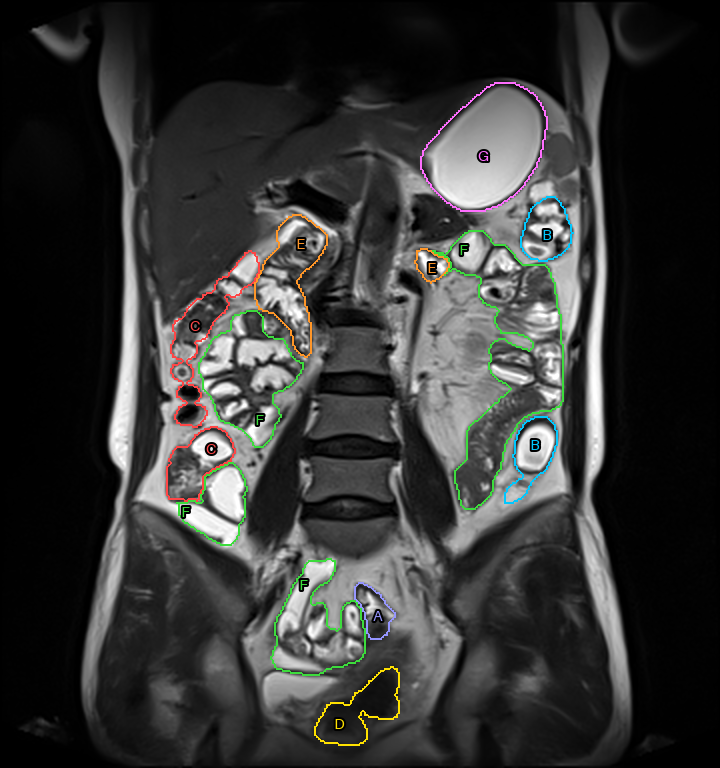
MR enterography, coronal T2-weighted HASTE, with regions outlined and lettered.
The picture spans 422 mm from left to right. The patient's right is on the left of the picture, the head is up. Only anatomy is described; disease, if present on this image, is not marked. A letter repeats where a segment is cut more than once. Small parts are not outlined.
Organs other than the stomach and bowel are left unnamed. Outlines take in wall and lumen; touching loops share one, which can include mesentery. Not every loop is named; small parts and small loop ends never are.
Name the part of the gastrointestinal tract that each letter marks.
A: sigmoid colon
B: descending colon
C: ascending colon
D: rectum
E: duodenum
F: small intestine
G: stomach